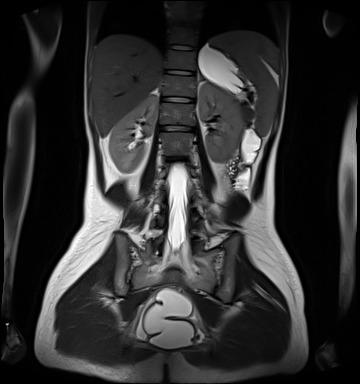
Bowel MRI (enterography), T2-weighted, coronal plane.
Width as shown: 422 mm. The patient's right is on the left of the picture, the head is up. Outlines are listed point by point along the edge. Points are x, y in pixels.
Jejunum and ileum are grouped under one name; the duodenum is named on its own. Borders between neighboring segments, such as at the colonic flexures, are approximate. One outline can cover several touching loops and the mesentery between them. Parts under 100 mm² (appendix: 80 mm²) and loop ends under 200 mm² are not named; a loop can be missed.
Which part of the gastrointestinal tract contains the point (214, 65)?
Stomach.
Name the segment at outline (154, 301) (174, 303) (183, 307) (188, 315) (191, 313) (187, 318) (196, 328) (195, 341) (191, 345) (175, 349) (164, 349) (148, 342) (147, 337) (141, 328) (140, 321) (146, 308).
Rectum.
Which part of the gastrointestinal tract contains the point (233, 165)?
Small intestine.
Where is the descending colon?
Outline (247, 127) (254, 129) (262, 139) (262, 145) (252, 164) (249, 187) (244, 191) (234, 191) (231, 188) (229, 178) (242, 167) (238, 154) (242, 132).
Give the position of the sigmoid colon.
Outline (165, 287) (175, 289) (187, 296) (192, 303) (192, 312) (188, 314) (183, 306) (174, 302) (155, 300) (156, 293).
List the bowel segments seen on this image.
Seen on this image: the stomach on the patient's left, the small intestine on the patient's left, the descending colon on the patient's left, the sigmoid colon and the rectum.